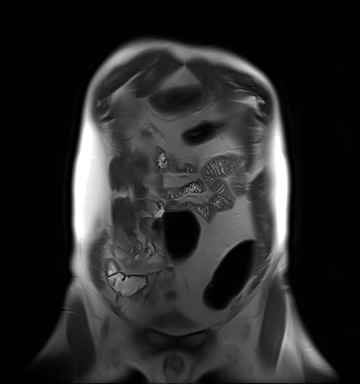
MR enterography, coronal T2-weighted HASTE: 7 slices, ordered from front to back.
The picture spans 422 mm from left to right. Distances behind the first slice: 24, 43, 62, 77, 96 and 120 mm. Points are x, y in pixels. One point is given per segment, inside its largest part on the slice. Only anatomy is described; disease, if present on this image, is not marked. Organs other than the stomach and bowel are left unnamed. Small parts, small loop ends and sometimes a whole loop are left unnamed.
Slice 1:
Stomach (176, 100), jejunum/ileum (158, 213), transverse colon (205, 131), descending colon (231, 276), sigmoid colon (181, 230).
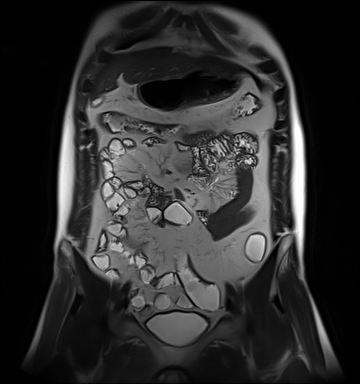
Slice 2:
Stomach (198, 86), jejunum/ileum (109, 168), transverse colon (115, 122), descending colon (255, 247), sigmoid colon (206, 295).
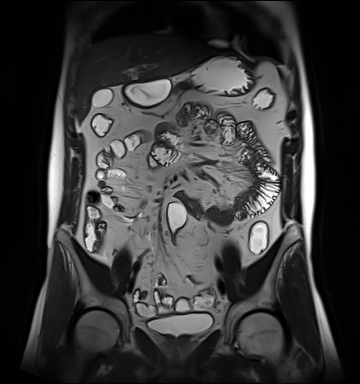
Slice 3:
Stomach (227, 75), jejunum/ileum (270, 194), cecum (93, 241), ascending colon (92, 214), transverse colon (264, 99), descending colon (259, 235), sigmoid colon (176, 213).
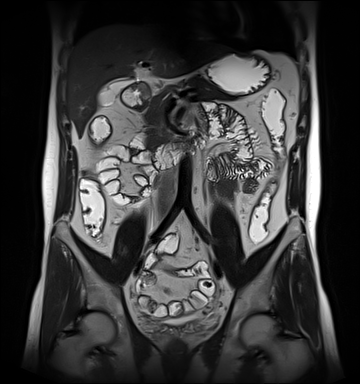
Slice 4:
Stomach (237, 75), duodenum (166, 156), jejunum/ileum (261, 166), ascending colon (93, 205), transverse colon (101, 123), descending colon (273, 103), sigmoid colon (169, 245), rectum (177, 348).
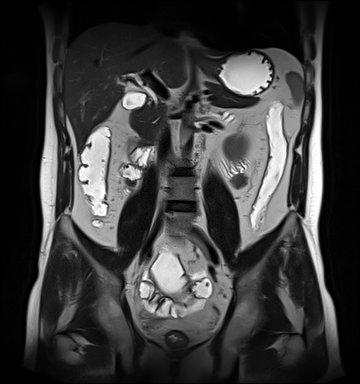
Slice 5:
Stomach (248, 74), duodenum (143, 157), jejunum/ileum (143, 286), ascending colon (92, 174), transverse colon (101, 128), descending colon (278, 145), sigmoid colon (167, 272), rectum (175, 339).
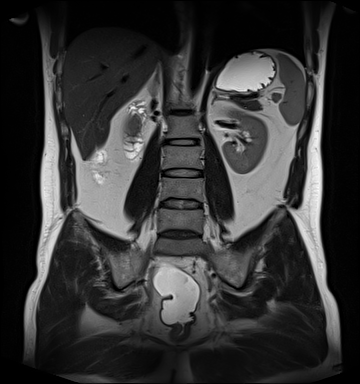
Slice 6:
Stomach (253, 71), duodenum (132, 147), sigmoid colon (169, 280), rectum (178, 312).
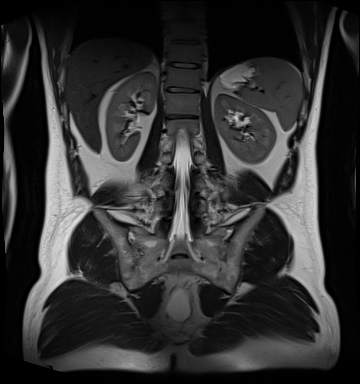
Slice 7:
Stomach (233, 78), rectum (178, 307).
In order along the tract: stomach on slices 1, 2, 3, 4, 5, 6 and 7; duodenum on slices 4, 5 and 6; jejunum/ileum on slices 1, 2, 3, 4 and 5; cecum on slice 3; ascending colon on slices 3, 4 and 5; transverse colon on slices 1, 2, 3, 4 and 5; descending colon on slices 1, 2, 3, 4 and 5; sigmoid colon on slices 1, 2, 3, 4, 5 and 6; rectum on slices 4, 5, 6 and 7.